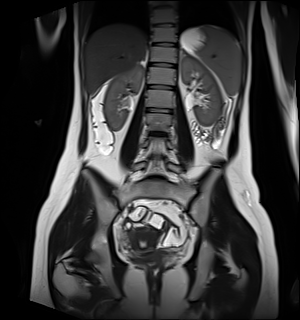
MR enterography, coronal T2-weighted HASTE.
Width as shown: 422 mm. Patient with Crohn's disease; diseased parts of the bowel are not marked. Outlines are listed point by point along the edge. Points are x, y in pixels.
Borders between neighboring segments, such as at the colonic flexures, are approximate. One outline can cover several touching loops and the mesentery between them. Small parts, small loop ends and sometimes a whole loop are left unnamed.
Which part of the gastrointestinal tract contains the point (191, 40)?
Stomach.
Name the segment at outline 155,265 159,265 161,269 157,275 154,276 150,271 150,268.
Rectum.
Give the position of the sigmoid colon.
Outline 139,205 146,206 153,212 161,213 180,228 185,228 188,231 186,241 179,247 163,246 162,241 165,235 164,231 158,230 147,223 139,221 134,222 129,219 129,212.
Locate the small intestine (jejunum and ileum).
Outline 192,119 195,120 202,128 211,129 212,136 208,144 201,146 196,144 190,128 190,123.
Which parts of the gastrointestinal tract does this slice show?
This slice shows the stomach to the left of the midline, the small intestine (jejunum and ileum) to the left of the midline, the ascending colon to the right of the midline, the descending colon to the left of the midline, the sigmoid colon on both sides of the midline and the rectum.